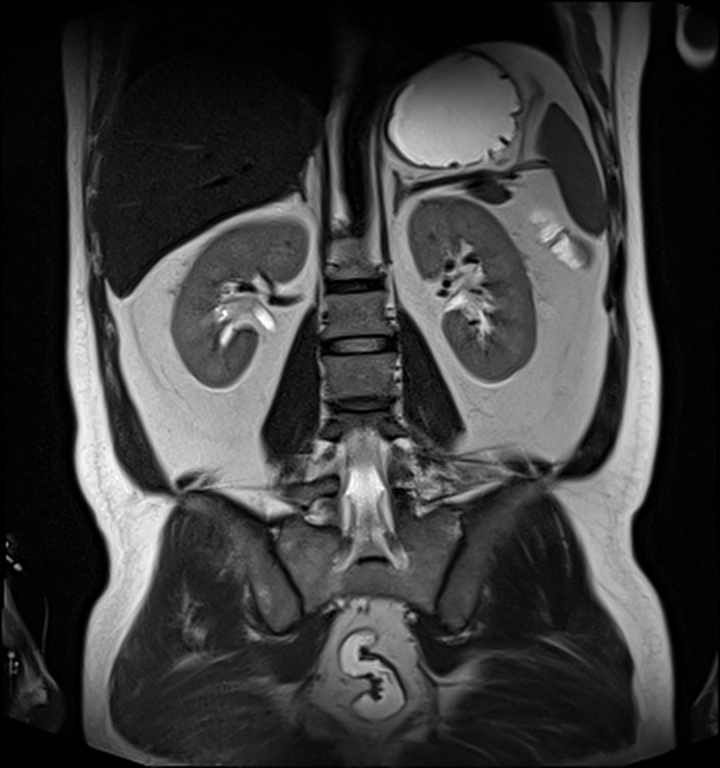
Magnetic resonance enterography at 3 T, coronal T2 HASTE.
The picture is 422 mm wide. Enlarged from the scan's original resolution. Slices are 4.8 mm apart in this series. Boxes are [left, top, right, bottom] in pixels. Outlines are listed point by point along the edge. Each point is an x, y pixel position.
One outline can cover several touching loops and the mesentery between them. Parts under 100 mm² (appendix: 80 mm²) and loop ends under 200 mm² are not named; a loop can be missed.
Gastrointestinal tract on this slice:
- Stomach: box [384, 50, 525, 169]
- Descending colon: outline 536,206 549,206 563,216 577,240 581,258 579,267 560,263 538,241 536,230 528,219 530,210
- Rectum: outline 346,636 369,646 397,668 407,688 407,705 395,717 368,723 350,711 352,698 365,692 370,682 352,679 340,671 336,652